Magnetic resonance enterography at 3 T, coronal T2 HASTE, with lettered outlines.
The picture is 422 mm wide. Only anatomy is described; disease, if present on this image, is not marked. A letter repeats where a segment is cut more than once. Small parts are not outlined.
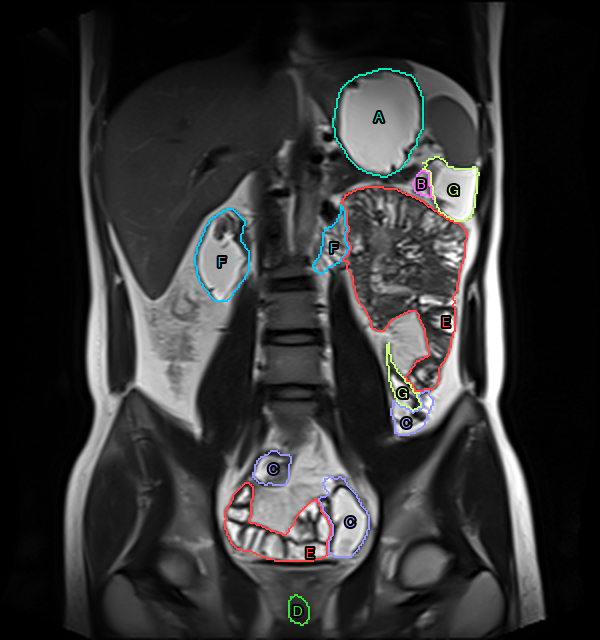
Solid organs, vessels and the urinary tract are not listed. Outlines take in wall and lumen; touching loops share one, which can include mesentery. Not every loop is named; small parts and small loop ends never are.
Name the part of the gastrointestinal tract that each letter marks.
A: stomach
B: transverse colon
C: sigmoid colon
D: rectum
E: small intestine
F: duodenum
G: descending colon